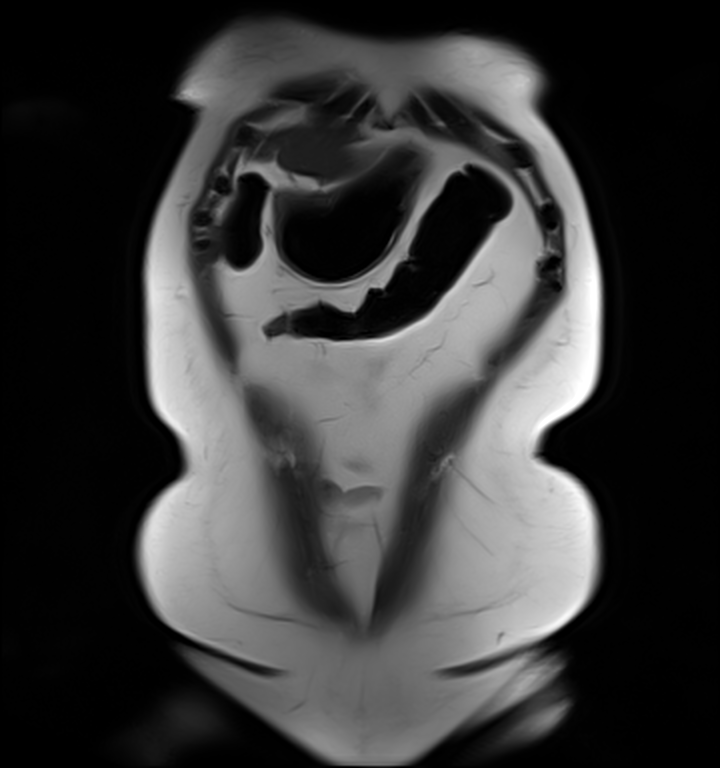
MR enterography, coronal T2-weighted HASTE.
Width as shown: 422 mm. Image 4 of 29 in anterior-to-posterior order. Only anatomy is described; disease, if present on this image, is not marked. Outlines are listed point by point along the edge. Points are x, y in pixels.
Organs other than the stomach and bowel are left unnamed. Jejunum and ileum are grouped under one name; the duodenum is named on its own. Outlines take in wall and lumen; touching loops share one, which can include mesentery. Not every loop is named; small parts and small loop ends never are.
The slice passes through the stomach on both sides, the small intestine (jejunum and ileum) and the transverse colon on both sides.
{"stomach": "outline (392, 144) (427, 148) (429, 167) (417, 207) (405, 220) (405, 233) (385, 261) (359, 277) (339, 283) (314, 283) (284, 265) (274, 253) (272, 237) (272, 200) (276, 190) (325, 192) (373, 164)", "small intestine (jejunum and ileum)": "outline (326, 482) (333, 482) (342, 496) (354, 488) (381, 488) (385, 493) (367, 505) (342, 505) (339, 501) (328, 505) (322, 501) (324, 490) (320, 487)", "transverse colon": "outline (242, 170) (261, 172) (271, 180) (271, 193) (261, 212) (263, 255) (251, 271) (230, 271) (210, 237) (210, 226) (218, 223) (230, 203) (232, 178); outline (462, 162) (479, 162) (484, 168) (491, 168) (509, 186) (515, 205) (491, 230) (487, 243) (437, 307) (411, 327) (377, 339) (270, 339) (260, 335) (260, 322) (278, 312) (316, 300) (331, 300) (353, 310) (366, 288) (385, 286) (396, 262) (408, 257) (408, 240) (416, 231) (422, 210) (434, 199) (444, 174) (452, 168) (461, 170)"}